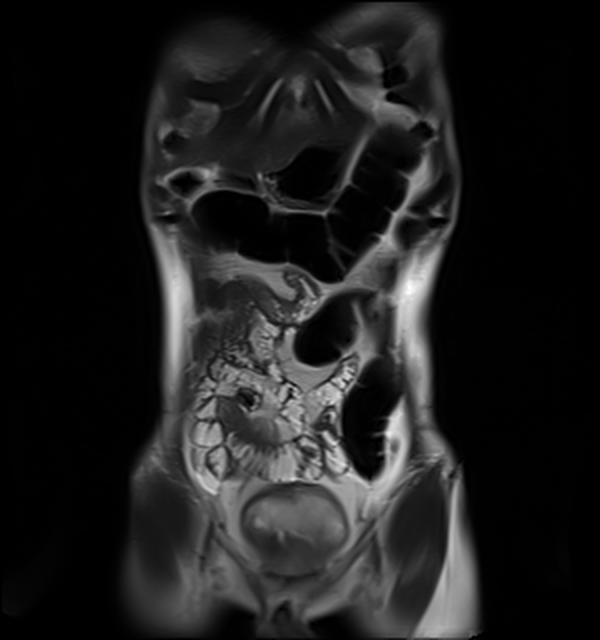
Coronal T2-weighted MRI of the abdomen and pelvis (MR enterography).
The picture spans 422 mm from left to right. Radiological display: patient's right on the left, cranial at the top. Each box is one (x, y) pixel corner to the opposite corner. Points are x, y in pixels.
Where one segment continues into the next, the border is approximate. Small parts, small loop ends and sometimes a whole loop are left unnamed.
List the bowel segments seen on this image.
The slice passes through the stomach on both sides, the small intestine on both sides, the transverse colon on both sides, the descending colon on the left side and the sigmoid colon.
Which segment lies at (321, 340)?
Sigmoid colon.
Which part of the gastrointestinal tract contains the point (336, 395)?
Small intestine.
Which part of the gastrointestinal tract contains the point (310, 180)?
Stomach.
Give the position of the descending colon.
Box (394, 194) to (431, 249).